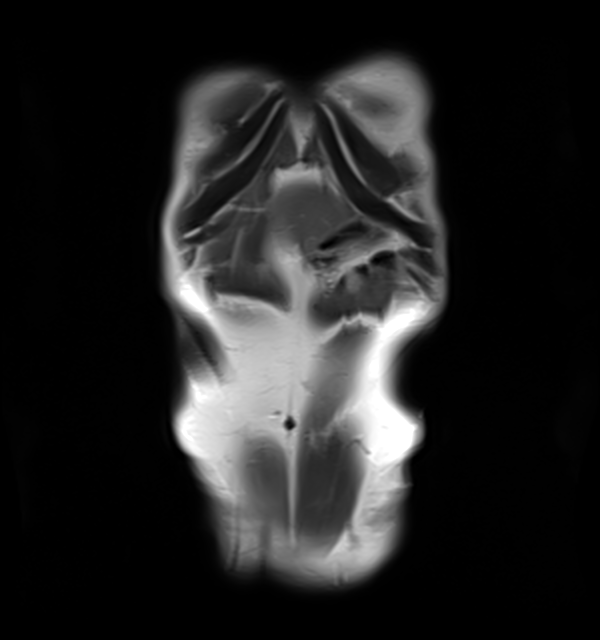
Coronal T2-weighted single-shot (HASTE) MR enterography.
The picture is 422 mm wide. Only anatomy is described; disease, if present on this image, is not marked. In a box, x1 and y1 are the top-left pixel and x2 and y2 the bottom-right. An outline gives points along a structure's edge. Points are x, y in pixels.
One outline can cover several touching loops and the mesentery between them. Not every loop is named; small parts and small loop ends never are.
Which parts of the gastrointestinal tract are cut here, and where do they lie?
This slice shows the stomach and the transverse colon to the left of the midline.
The stomach lies at box x1=302 y1=218 x2=389 y2=269.
The transverse colon occupies box x1=340 y1=248 x2=399 y2=289.